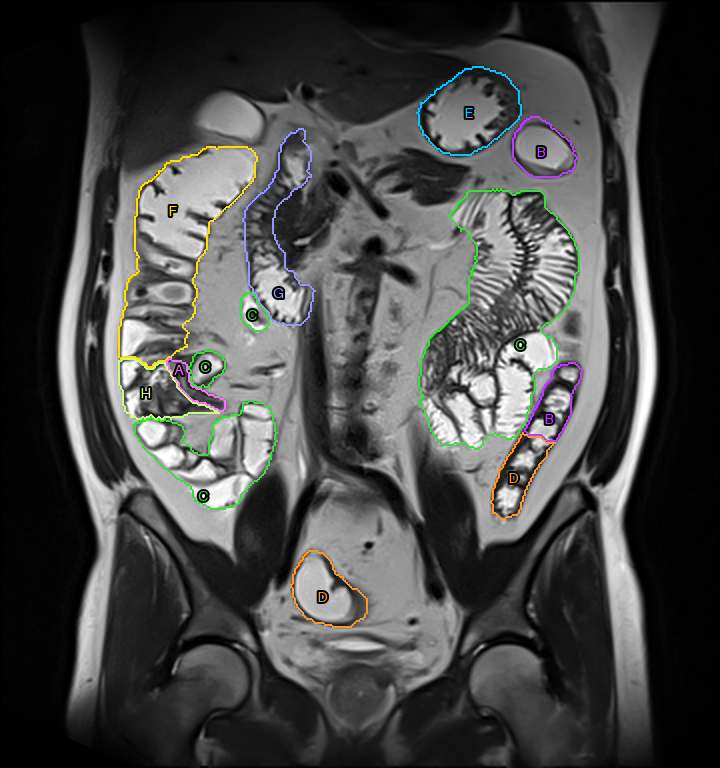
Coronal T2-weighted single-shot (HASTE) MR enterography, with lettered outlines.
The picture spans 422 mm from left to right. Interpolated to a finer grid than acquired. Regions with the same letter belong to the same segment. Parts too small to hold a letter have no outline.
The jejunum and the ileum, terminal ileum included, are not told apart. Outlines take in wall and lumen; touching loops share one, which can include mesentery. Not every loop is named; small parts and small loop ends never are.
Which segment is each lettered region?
A: appendix
B: descending colon
C: small intestine
D: sigmoid colon
E: stomach
F: ascending colon
G: duodenum
H: cecum